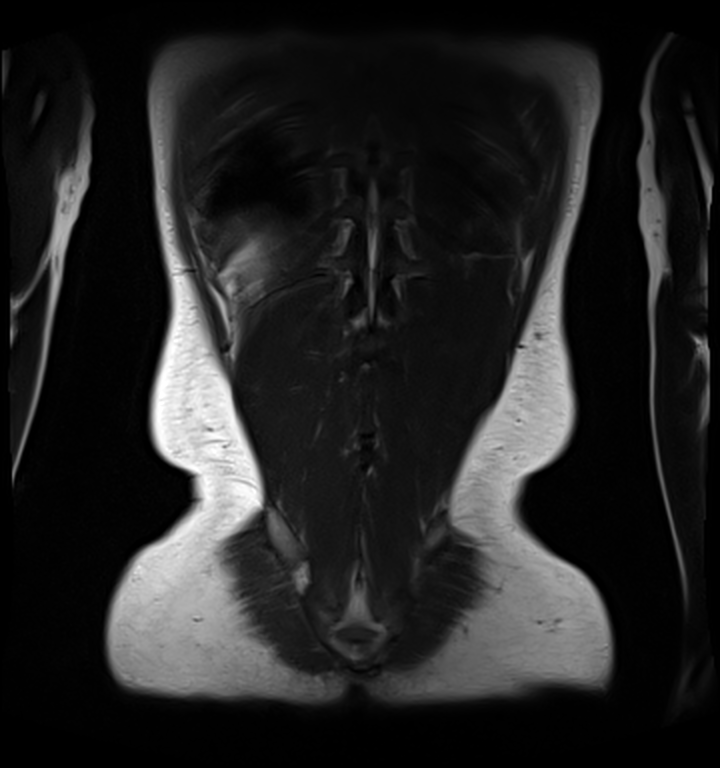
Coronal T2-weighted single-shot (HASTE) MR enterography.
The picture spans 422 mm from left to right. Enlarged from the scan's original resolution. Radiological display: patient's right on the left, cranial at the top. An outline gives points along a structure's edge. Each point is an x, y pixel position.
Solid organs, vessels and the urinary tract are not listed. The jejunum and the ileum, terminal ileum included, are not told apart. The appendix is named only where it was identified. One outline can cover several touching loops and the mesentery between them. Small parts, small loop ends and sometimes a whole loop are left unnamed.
This image shows no part of the stomach, small intestine, colon or rectum.